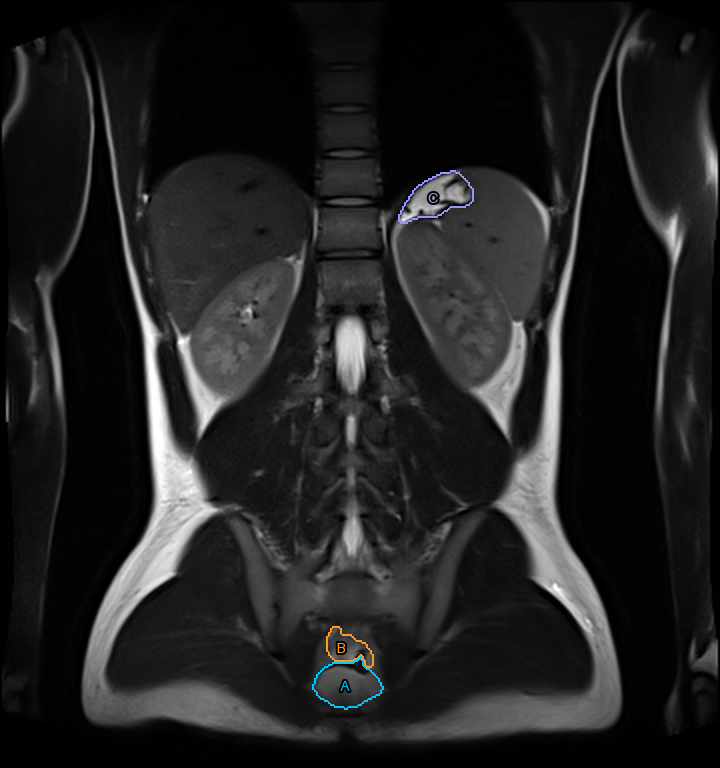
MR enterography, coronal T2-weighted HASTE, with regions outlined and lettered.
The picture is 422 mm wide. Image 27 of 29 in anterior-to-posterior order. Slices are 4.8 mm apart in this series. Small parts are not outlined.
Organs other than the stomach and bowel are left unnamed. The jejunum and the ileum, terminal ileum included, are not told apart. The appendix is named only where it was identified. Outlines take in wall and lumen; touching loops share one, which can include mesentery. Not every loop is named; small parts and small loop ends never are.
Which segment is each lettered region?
A: rectum
B: sigmoid colon
C: stomach